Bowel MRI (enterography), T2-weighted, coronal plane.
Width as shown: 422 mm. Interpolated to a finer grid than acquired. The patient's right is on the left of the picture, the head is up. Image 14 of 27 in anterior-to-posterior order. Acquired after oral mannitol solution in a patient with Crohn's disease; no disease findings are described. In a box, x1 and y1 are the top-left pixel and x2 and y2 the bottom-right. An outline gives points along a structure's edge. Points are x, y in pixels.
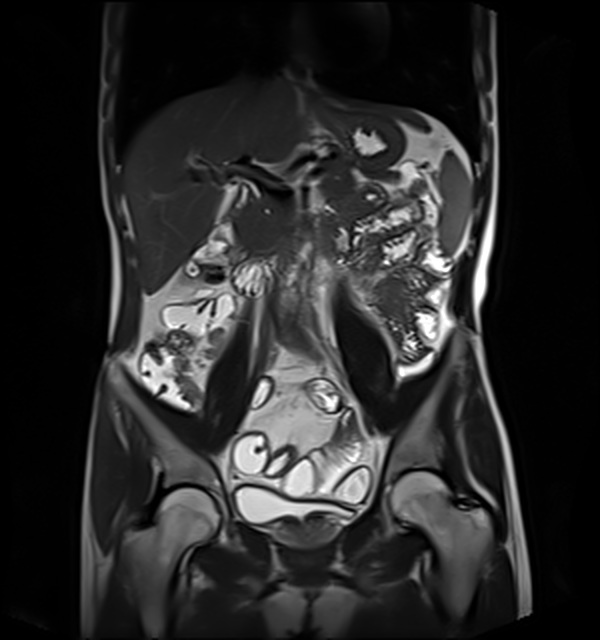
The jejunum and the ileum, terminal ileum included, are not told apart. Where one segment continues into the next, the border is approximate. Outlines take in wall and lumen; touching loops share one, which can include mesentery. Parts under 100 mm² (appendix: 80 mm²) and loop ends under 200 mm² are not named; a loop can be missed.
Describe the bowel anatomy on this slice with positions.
The slice passes through the stomach on the patient's left, the duodenum, the small intestine on both sides of the midline, the cecum on the patient's right, the ascending colon on the patient's right, the transverse colon on the patient's right, the descending colon on the patient's left and the sigmoid colon on the patient's left.
The stomach is seen at box x1=336 y1=114 x2=403 y2=173.
Duodenum, 2 separate parts: outline 242,182 251,188 253,197 233,216 233,229 237,239 252,254 293,256 302,251 304,242 311,242 309,259 295,268 293,283 284,285 281,279 276,279 265,295 255,299 236,293 230,283 228,236 224,226 228,225 226,216; box x1=314 y1=202 x2=337 y2=239.
The small intestine lies in 4 separate regions: outline 178,356 187,358 189,362 187,375 199,388 199,399 195,405 191,406 191,409 184,397 184,386 186,385 184,376 176,367; outline 310,378 329,378 337,384 363,430 363,457 331,484 329,493 290,497 274,485 273,479 261,473 240,473 232,465 230,454 236,438 250,432 265,434 270,452 293,446 298,458 325,446 338,425 338,414 324,413 310,401 304,391 304,384; box x1=250 y1=376 x2=275 y2=409; box x1=332 y1=182 x2=453 y2=363.
The cecum occupies outline 150,342 161,342 175,356 175,369 185,382 179,405 170,405 152,395 140,379 138,356.
Ascending colon, 2 separate parts: outline 168,328 181,328 186,334 197,338 193,347 176,357 161,341 150,341 146,345 150,340 163,336; outline 196,250 197,259 207,268 207,275 188,279 182,273 182,268.
Transverse colon: outline 214,228 225,242 225,279 215,288 213,295 229,294 235,302 235,309 221,325 208,329 201,337 194,337 181,327 166,327 160,319 160,310 178,298 189,298 200,286 206,285 200,278 208,275 208,268 198,259 196,252 212,237.
The descending colon appears in 2 parts: outline 432,348 431,361 423,371 416,371 411,377 396,377 398,360 402,364 417,364; outline 416,178 429,184 427,189 439,206 439,219 435,227 424,225 418,198 410,193 410,184.
The sigmoid colon lies at box x1=330 y1=466 x2=373 y2=505.